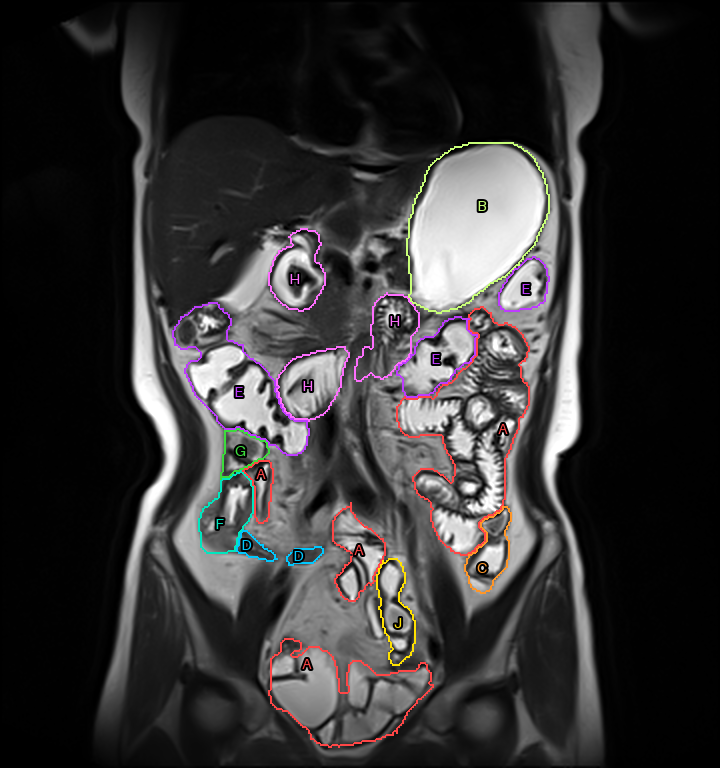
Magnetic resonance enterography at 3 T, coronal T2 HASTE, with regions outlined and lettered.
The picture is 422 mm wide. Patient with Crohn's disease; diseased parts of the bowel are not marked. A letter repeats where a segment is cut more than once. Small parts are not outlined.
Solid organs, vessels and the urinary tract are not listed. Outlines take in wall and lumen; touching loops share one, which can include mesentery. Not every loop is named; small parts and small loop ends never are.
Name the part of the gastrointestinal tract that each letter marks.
A: jejunum/ileum
B: stomach
C: descending colon
D: appendix
E: transverse colon
F: cecum
G: ascending colon
H: duodenum
J: sigmoid colon